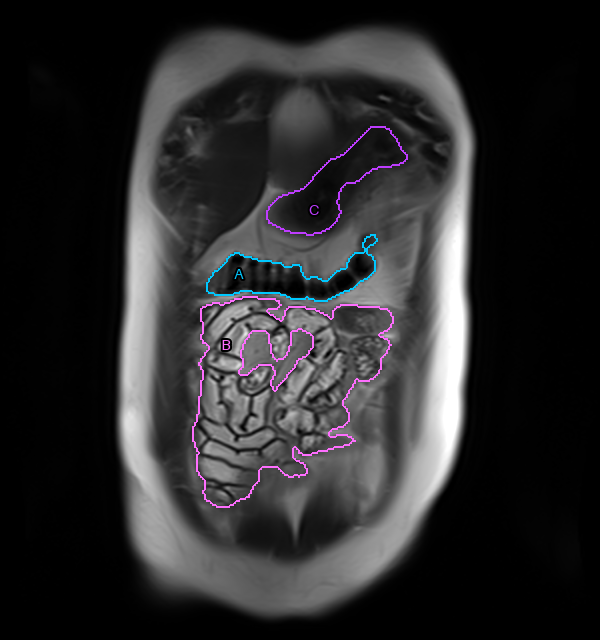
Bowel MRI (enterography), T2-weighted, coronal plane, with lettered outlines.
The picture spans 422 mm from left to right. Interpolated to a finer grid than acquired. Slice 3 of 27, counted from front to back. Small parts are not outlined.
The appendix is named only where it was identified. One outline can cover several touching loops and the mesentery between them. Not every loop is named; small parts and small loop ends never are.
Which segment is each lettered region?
A: transverse colon
B: small intestine (jejunum and ileum)
C: stomach